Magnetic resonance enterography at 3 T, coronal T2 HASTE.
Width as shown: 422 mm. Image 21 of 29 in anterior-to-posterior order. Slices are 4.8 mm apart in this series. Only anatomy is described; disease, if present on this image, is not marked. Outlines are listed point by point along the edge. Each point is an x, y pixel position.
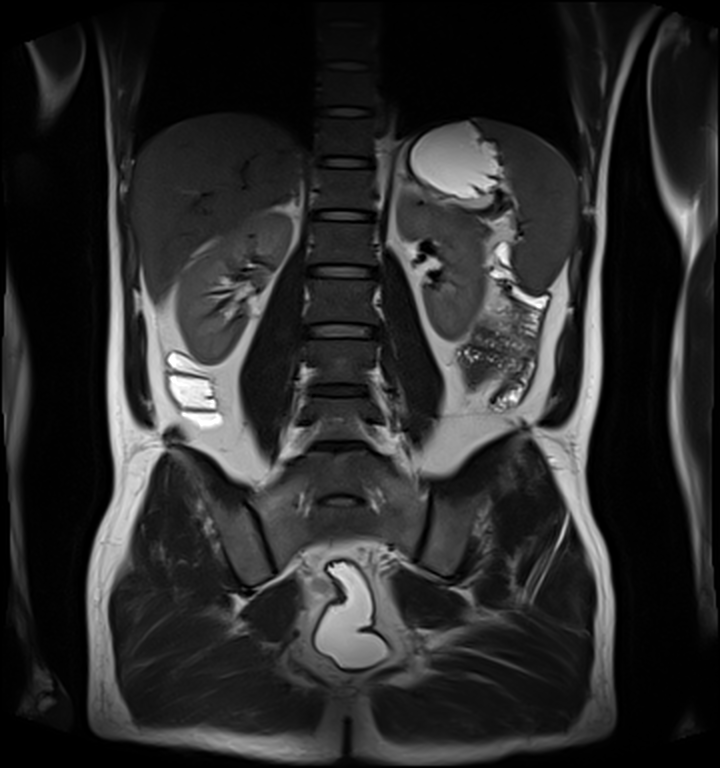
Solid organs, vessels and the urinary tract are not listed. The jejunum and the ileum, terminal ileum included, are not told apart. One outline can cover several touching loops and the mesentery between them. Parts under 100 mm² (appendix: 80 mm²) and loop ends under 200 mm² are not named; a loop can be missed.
This slice shows the stomach to the left of the midline, the small bowel to the left of the midline, the ascending colon to the right of the midline, the descending colon to the left of the midline, the sigmoid colon and the rectum.
{"stomach": "outline (462, 118) (475, 122) (499, 146) (505, 166) (501, 185) (481, 201) (444, 197) (412, 179) (406, 167) (408, 146) (424, 130)", "small bowel": "outline (506, 304) (513, 308) (513, 329) (539, 348) (539, 355) (526, 357) (519, 373) (494, 377) (479, 389) (468, 391) (456, 361) (456, 350) (468, 341) (480, 320) (493, 316)", "ascending colon": "outline (172, 348) (185, 350) (213, 382) (217, 407) (223, 416) (219, 427) (200, 429) (184, 419) (168, 397) (162, 360)", "descending colon": "outline (500, 240) (511, 246) (517, 283) (532, 294) (544, 290) (551, 292) (539, 347) (534, 347) (514, 329) (514, 308) (502, 295) (500, 286) (488, 275) (488, 258) (494, 244); outline (530, 356) (537, 358) (537, 373) (525, 399) (503, 413) (492, 411) (488, 407) (490, 396) (504, 378) (519, 374)", "sigmoid colon": "outline (338, 556) (345, 556) (361, 567) (338, 567) (330, 579) (324, 573) (324, 564)", "rectum": "outline (338, 568) (361, 568) (369, 578) (375, 600) (375, 627) (393, 648) (389, 659) (359, 673) (340, 671) (314, 651) (310, 641) (324, 604) (338, 595) (332, 583) (332, 574)"}